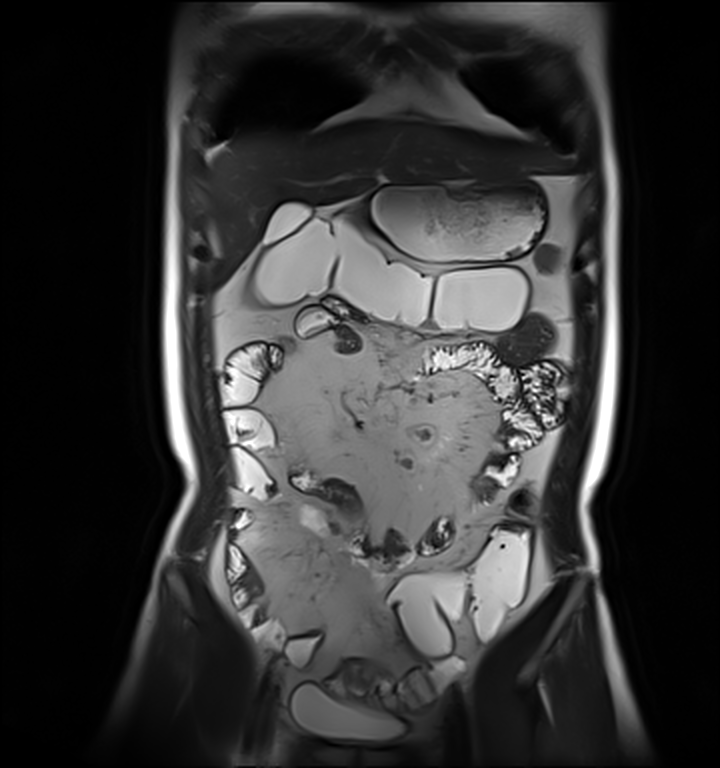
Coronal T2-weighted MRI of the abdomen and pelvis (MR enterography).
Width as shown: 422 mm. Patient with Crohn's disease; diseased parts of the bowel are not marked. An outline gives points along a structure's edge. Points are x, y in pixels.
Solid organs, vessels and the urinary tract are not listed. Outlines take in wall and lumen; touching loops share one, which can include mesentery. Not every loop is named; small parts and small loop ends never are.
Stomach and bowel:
- Stomach: outline (500, 172) (521, 172) (539, 182) (549, 202) (549, 223) (543, 237) (525, 257) (515, 261) (416, 261) (352, 223) (344, 213) (348, 202) (369, 196) (382, 182) (441, 184) (448, 190) (457, 190)
- Small intestine: outline (284, 336) (291, 338) (295, 347) (287, 350) (281, 369) (267, 378) (253, 402) (253, 407) (269, 418) (277, 432) (279, 445) (255, 455) (275, 478) (281, 493) (271, 501) (256, 501) (230, 485) (232, 468) (218, 413) (216, 372) (232, 348) (250, 340) (277, 342); outline (236, 506) (253, 514) (253, 523) (239, 534) (237, 543) (263, 578) (263, 599) (269, 615) (277, 618) (288, 634) (301, 634) (312, 628) (325, 632) (323, 645) (305, 669) (294, 669) (279, 651) (256, 643) (238, 621) (224, 577) (226, 524) (234, 517); outline (294, 462) (305, 464) (320, 478) (339, 478) (351, 484) (363, 502) (361, 519) (350, 521) (342, 517) (333, 505) (290, 487) (286, 472); outline (328, 294) (341, 298) (352, 310) (367, 318) (347, 322) (363, 340) (361, 351) (353, 355) (336, 353) (327, 335) (300, 339) (292, 329) (294, 314) (302, 306) (315, 304); outline (306, 502) (327, 510) (333, 531) (328, 529) (318, 535) (300, 523) (300, 508); outline (452, 654) (465, 660) (465, 671) (431, 705) (415, 713) (384, 707) (373, 699) (340, 703) (318, 687) (318, 682) (346, 656) (361, 656) (380, 674) (397, 680) (414, 666) (437, 662); outline (438, 516) (449, 516) (455, 522) (453, 543) (437, 555) (416, 557) (409, 565) (383, 577) (374, 577) (348, 551) (348, 544) (358, 530) (363, 530) (369, 541) (377, 546) (382, 543) (384, 532) (395, 528) (407, 545) (413, 546); outline (528, 314) (543, 314) (557, 326) (559, 341) (549, 357) (565, 364) (569, 395) (561, 425) (548, 431) (541, 443) (521, 456) (515, 481) (500, 489) (486, 505) (474, 499) (470, 480) (480, 471) (488, 452) (502, 447) (494, 439) (502, 406) (465, 369) (420, 375) (422, 352) (430, 344) (491, 342) (507, 334)
- Transverse colon: outline (312, 214) (347, 222) (390, 260) (405, 262) (426, 274) (492, 264) (521, 266) (533, 286) (531, 305) (511, 329) (457, 335) (410, 331) (379, 321) (362, 323) (368, 319) (365, 315) (329, 291) (279, 309) (246, 307) (242, 288) (260, 246) (301, 226)
- Descending colon: outline (520, 486) (533, 490) (537, 517) (531, 589) (527, 599) (518, 605) (503, 585) (474, 563) (474, 554) (482, 547) (490, 528) (502, 519) (508, 496)
- Sigmoid colon: outline (472, 558) (482, 572) (509, 592) (519, 607) (507, 614) (497, 635) (487, 643) (476, 639) (470, 620) (462, 617) (453, 624) (455, 651) (449, 657) (437, 661) (412, 657) (404, 649) (396, 633) (396, 618) (384, 601) (388, 588) (402, 574) (451, 570)